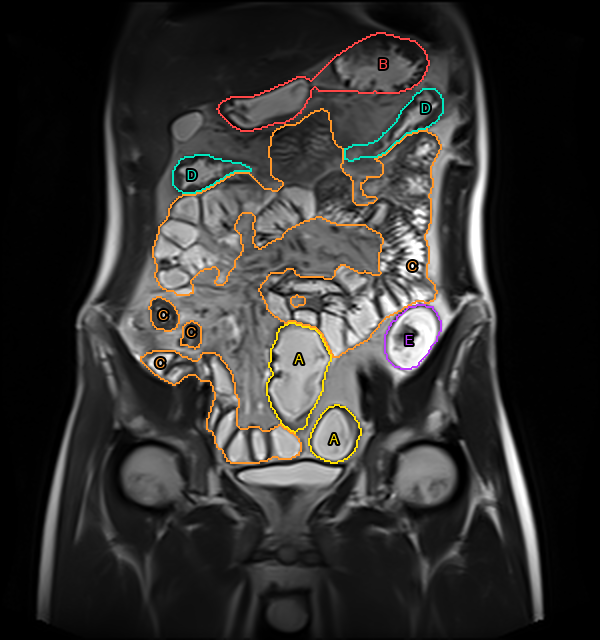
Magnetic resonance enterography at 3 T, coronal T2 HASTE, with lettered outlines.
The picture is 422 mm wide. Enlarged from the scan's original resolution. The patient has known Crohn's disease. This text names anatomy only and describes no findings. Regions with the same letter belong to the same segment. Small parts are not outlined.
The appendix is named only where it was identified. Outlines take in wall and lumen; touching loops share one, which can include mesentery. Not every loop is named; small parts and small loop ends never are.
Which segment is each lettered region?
A: sigmoid colon
B: stomach
C: small intestine
D: transverse colon
E: descending colon